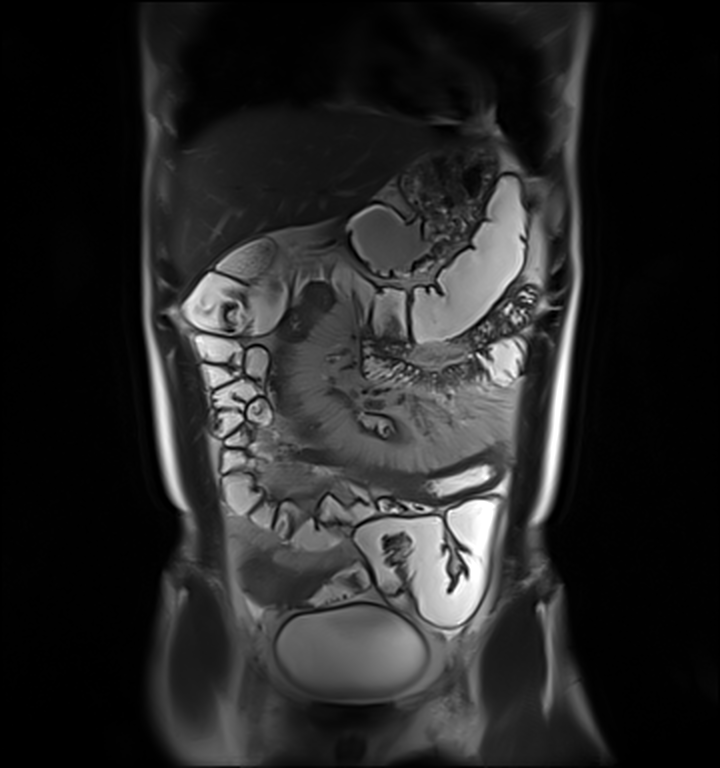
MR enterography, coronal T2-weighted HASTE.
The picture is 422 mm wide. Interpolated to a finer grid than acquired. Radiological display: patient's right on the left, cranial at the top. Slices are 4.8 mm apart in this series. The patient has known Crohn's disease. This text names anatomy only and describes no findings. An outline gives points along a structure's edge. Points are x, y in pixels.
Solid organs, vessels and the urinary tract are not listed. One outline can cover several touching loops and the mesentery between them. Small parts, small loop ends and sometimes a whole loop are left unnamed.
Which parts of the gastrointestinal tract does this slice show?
The slice passes through the stomach, the jejunum/ileum on both sides of the midline, the transverse colon on both sides of the midline, the descending colon to the left of the midline and the sigmoid colon.
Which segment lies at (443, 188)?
Stomach.
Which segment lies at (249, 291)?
Transverse colon.
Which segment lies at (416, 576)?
Sigmoid colon.
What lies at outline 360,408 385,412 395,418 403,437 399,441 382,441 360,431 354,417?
Jejunum/ileum.
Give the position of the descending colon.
Outline 494,494 501,496 503,509 493,546 489,589 475,617 465,627 454,629 450,596 460,571 462,544 442,514 466,498 491,498.